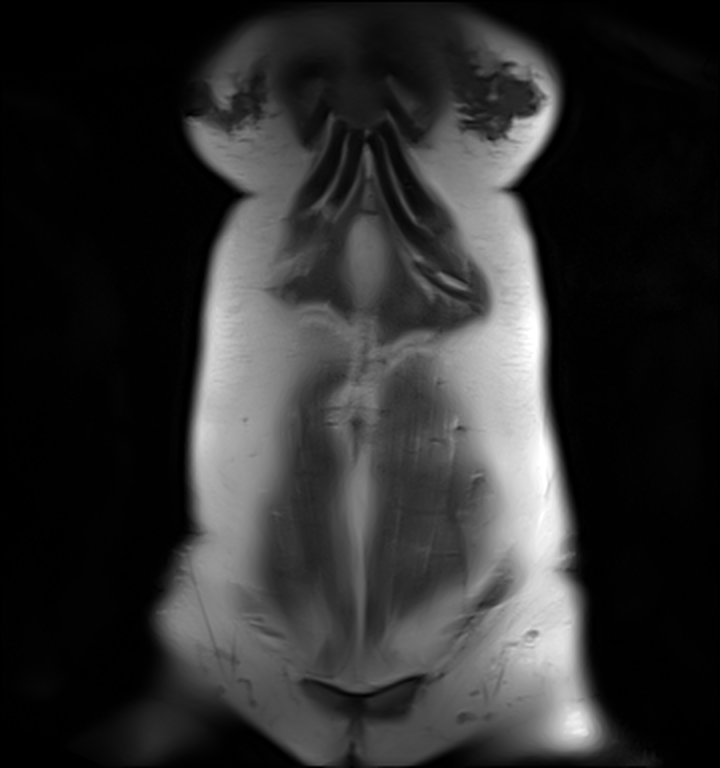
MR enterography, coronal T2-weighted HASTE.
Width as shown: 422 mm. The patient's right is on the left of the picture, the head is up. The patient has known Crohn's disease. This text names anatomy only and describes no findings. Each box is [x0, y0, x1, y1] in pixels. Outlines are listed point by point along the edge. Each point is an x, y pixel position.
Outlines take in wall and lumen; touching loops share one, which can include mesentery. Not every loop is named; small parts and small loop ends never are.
This image shows no part of the stomach, small intestine, colon or rectum.